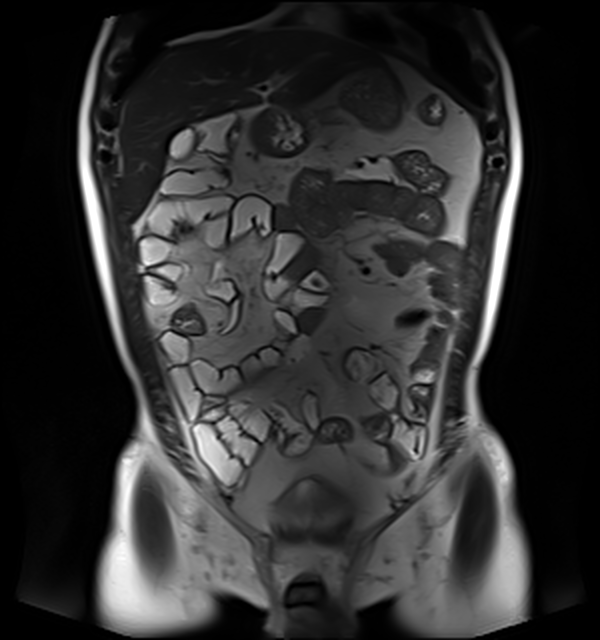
Coronal T2-weighted MRI of the abdomen and pelvis (MR enterography).
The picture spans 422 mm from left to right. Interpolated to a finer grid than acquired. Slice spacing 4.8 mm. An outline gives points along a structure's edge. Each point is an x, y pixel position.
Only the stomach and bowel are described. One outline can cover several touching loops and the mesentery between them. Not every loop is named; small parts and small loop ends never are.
{"stomach": "outline 264,106 291,112 307,124 311,141 301,153 282,159 272,157 248,143 248,118 254,110; outline 364,74 389,74 401,84 405,107 395,131 378,133 368,129 359,119 338,107 338,88 346,80", "small intestine": "outline 402,148 425,152 432,164 449,174 449,185 441,196 447,214 447,229 441,239 461,250 461,267 453,270 459,276 459,309 451,314 453,325 447,332 439,360 427,420 429,435 425,455 419,461 412,461 389,443 378,445 368,437 362,420 380,410 370,399 366,384 352,381 344,373 342,358 346,350 354,346 371,350 395,378 401,393 406,393 412,383 408,368 424,347 430,318 446,304 430,295 424,279 428,268 423,263 414,265 407,275 396,277 386,269 384,260 376,253 376,246 392,238 428,240 402,227 387,211 344,211 337,227 327,235 318,237 305,232 317,252 317,267 331,278 333,284 323,315 293,346 291,357 286,357 281,365 248,379 235,397 264,410 276,404 295,410 302,394 311,390 319,398 321,417 345,418 353,426 353,439 345,443 316,441 307,453 299,457 284,457 273,441 266,441 255,463 247,470 247,479 241,487 228,489 220,485 196,455 190,426 166,377 166,358 156,343 156,336 168,327 170,314 176,306 191,302 207,326 205,335 191,338 194,358 205,358 221,368 239,364 244,356 269,344 276,337 272,312 284,305 268,301 260,285 262,268 270,255 274,236 264,239 250,231 225,249 216,251 204,243 199,229 192,229 177,242 171,254 172,260 189,264 189,273 177,282 177,301 169,307 154,307 146,301 140,283 144,266 138,263 136,242 142,235 142,218 158,198 189,198 214,190 227,190 238,198 251,194 269,200 274,206 287,206 290,184 302,168 327,170 334,184 346,178 369,178 411,188 394,167 394,156; outline 214,262 223,264 227,275 237,284 243,296 239,323 233,331 225,335 218,333 218,324 226,317 228,310 223,303 208,297 204,291", "ascending colon": "outline 192,168 223,168 231,176 231,185 225,191 214,189 189,197 166,197 156,193 156,184 168,172; outline 216,114 235,114 239,118 237,137 225,163 218,163 209,153 200,153 196,149 198,134 194,131 194,124", "transverse colon": "outline 378,154 393,156 393,167 401,176 399,181 392,183 369,177 352,177 352,166 356,160; outline 428,94 437,94 447,110 439,127 424,125 416,115 416,106", "sigmoid colon": "outline 384,444 389,444 395,448 405,460 405,469 397,477 386,477 384,473 384,470 390,467 388,452; outline 402,310 429,310 431,317 419,327 396,327 394,320"}